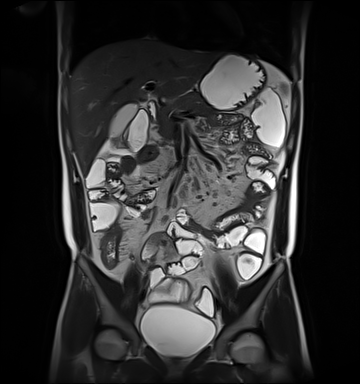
Bowel MRI (enterography), T2-weighted, coronal plane.
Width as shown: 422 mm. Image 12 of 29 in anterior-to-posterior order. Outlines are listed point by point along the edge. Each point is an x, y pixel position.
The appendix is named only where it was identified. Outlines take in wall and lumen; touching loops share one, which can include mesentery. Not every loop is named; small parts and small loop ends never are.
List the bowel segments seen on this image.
The slice passes through the stomach on the left side, the duodenum on both sides, the small intestine on both sides, the cecum on the right side, the ascending colon on the right side, the transverse colon on the right side, the descending colon on the left side and the sigmoid colon on both sides.
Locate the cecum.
Outline (116, 221) (117, 221) (114, 222) (110, 227) (108, 227) (102, 231) (93, 232) (91, 229) (90, 222) (107, 223).
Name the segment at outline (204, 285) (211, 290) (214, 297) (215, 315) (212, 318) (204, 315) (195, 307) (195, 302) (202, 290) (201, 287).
Sigmoid colon.
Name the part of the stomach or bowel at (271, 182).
Small intestine.
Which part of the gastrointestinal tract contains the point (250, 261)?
Descending colon.